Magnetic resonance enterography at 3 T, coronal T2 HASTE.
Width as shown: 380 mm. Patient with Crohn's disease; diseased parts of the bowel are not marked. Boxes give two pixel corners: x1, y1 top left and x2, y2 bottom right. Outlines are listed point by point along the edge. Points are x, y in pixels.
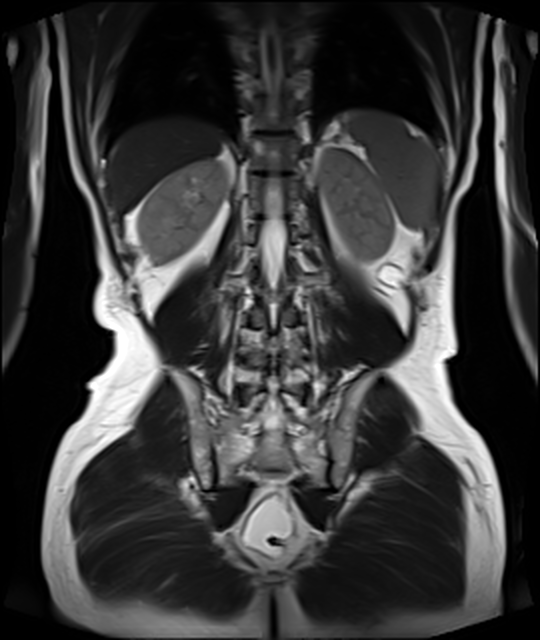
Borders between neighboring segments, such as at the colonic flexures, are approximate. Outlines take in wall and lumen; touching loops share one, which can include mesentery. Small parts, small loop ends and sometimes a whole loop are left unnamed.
The slice passes through the descending colon to the left of the midline and the rectum.
The descending colon lies at box x1=376 y1=256 x2=407 y2=297.
The rectum lies at box x1=240 y1=490 x2=297 y2=559.